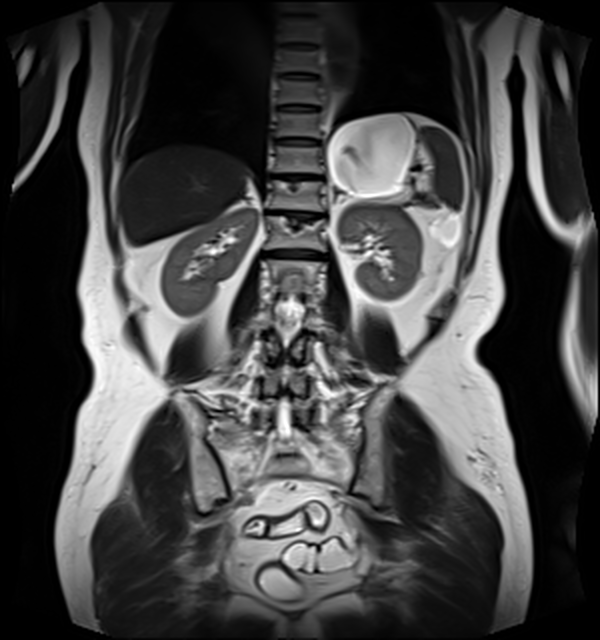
Coronal T2-weighted MRI of the abdomen and pelvis (MR enterography).
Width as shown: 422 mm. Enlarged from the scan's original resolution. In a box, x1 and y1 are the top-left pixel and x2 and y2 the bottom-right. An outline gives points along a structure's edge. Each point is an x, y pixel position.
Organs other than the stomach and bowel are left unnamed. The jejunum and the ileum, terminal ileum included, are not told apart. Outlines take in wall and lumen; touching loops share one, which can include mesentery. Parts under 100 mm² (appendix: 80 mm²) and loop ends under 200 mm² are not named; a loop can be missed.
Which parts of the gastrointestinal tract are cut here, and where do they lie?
The slice passes through the stomach to the left of the midline, the descending colon to the left of the midline, the sigmoid colon on both sides of the midline and the rectum.
The stomach occupies box x1=326 y1=112 x2=417 y2=199.
The descending colon lies at box x1=428 y1=212 x2=461 y2=249.
The sigmoid colon lies in 2 separate regions: box x1=242 y1=500 x2=331 y2=539; box x1=280 y1=534 x2=357 y2=573.
The rectum is seen at box x1=254 y1=560 x2=305 y2=603.